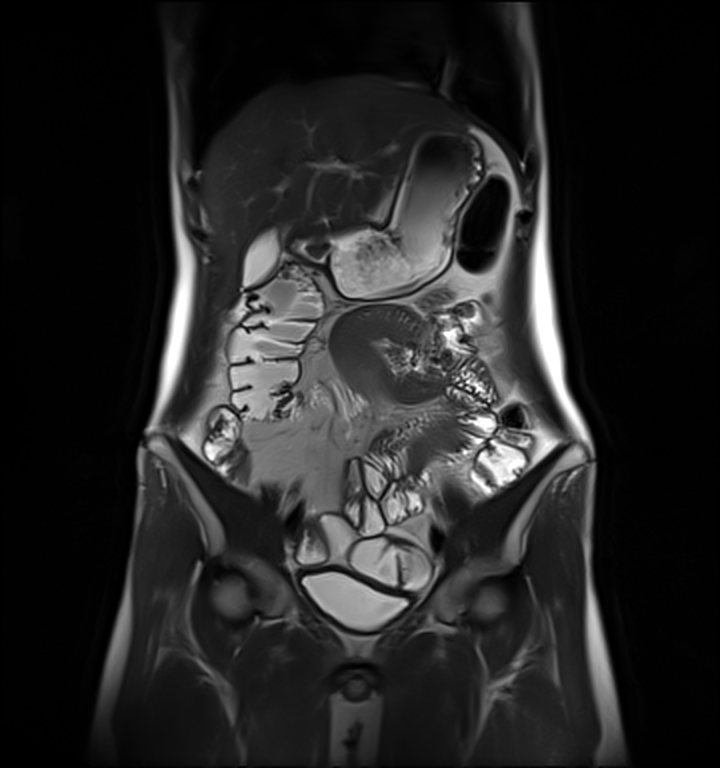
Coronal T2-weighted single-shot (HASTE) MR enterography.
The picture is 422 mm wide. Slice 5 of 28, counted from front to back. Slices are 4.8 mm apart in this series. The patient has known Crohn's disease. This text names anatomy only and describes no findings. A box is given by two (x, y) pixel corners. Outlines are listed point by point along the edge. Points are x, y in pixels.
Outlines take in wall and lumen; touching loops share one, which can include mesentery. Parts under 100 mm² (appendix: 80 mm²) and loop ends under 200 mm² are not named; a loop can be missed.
Bowel segments:
- Stomach: outline (428, 130) (463, 130) (479, 140) (485, 158) (485, 173) (457, 216) (453, 261) (439, 279) (411, 295) (383, 301) (346, 301) (332, 289) (321, 269) (290, 255) (284, 240) (302, 224) (330, 228) (381, 226) (406, 167) (408, 150)
- Small intestine (jejunum and ileum): box (200, 400)-(253, 489); outline (364, 304) (405, 306) (427, 324) (419, 332) (415, 349) (398, 345) (389, 337) (373, 340) (371, 347) (398, 382) (408, 374) (421, 376) (426, 370) (431, 370) (438, 380) (445, 380) (450, 364) (438, 334) (458, 338) (475, 334) (477, 357) (487, 364) (501, 398) (495, 406) (497, 427) (461, 463) (446, 465) (444, 460) (450, 454) (442, 453) (423, 466) (431, 483) (423, 492) (425, 509) (419, 515) (399, 525) (388, 525) (381, 535) (356, 539) (343, 557) (304, 567) (292, 557) (290, 530) (302, 516) (340, 509) (346, 460) (361, 456) (370, 440) (384, 428) (405, 426) (420, 414) (427, 414) (429, 425) (435, 426) (454, 415) (454, 406) (444, 397) (445, 393) (434, 393) (429, 401) (404, 405) (395, 393) (362, 401) (352, 389) (332, 361) (328, 342) (336, 318) (348, 308)
- Transverse colon: outline (286, 262) (307, 270) (325, 298) (325, 315) (305, 344) (299, 358) (301, 375) (289, 393) (311, 392) (314, 382) (337, 376) (361, 398) (361, 415) (322, 405) (308, 407) (293, 419) (252, 425) (230, 405) (228, 364) (224, 357) (226, 336) (232, 327) (228, 312) (244, 290) (265, 282); outline (486, 294) (491, 296) (491, 301) (483, 306) (485, 325) (479, 331) (465, 337) (451, 333) (433, 334) (435, 353) (445, 366) (443, 375) (431, 367) (415, 373) (390, 373) (384, 367) (384, 338) (393, 340) (398, 346) (411, 346) (417, 352) (420, 338) (436, 321) (432, 316) (438, 310) (455, 308) (458, 302) (468, 300) (479, 302); box (456, 176)-(509, 273)
- Descending colon: outline (506, 402) (521, 402) (531, 410) (533, 429) (529, 433) (535, 436) (535, 457) (511, 485) (493, 495) (484, 495) (470, 485) (466, 470) (498, 427) (498, 414)
- Sigmoid colon: box (346, 524)-(435, 593)